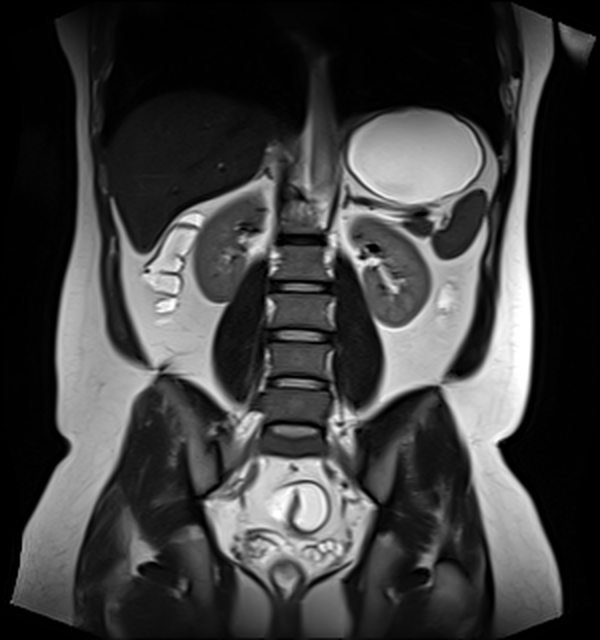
Coronal T2-weighted single-shot (HASTE) MR enterography.
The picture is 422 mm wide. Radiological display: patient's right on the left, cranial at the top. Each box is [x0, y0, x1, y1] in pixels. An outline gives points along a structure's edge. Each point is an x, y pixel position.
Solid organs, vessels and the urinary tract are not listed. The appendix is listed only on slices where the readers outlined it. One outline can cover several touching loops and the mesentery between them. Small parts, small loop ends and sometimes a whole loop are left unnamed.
{"stomach": "box [344, 106, 485, 203]", "ascending colon": "outline 182,222 189,222 199,228 199,231 185,256 185,265 181,272 183,287 177,296 177,307 171,314 173,319 154,325 152,322 160,317 154,309 156,294 142,281 140,274 172,224 175,226", "transverse colon": "outline 186,212 201,212 205,216 203,225 196,227 189,221 174,223 178,216", "descending colon": "box [436, 284, 455, 311]", "sigmoid colon": "outline 298,480 313,480 321,484 329,495 323,487 314,485 311,491 295,496 291,508 291,525 285,519 274,519 268,511 270,496 280,486", "rectum": "box [270, 558, 303, 599]; outline 314,486 323,488 329,496 329,519 317,531 302,537 290,527 292,508 296,496 311,492"}